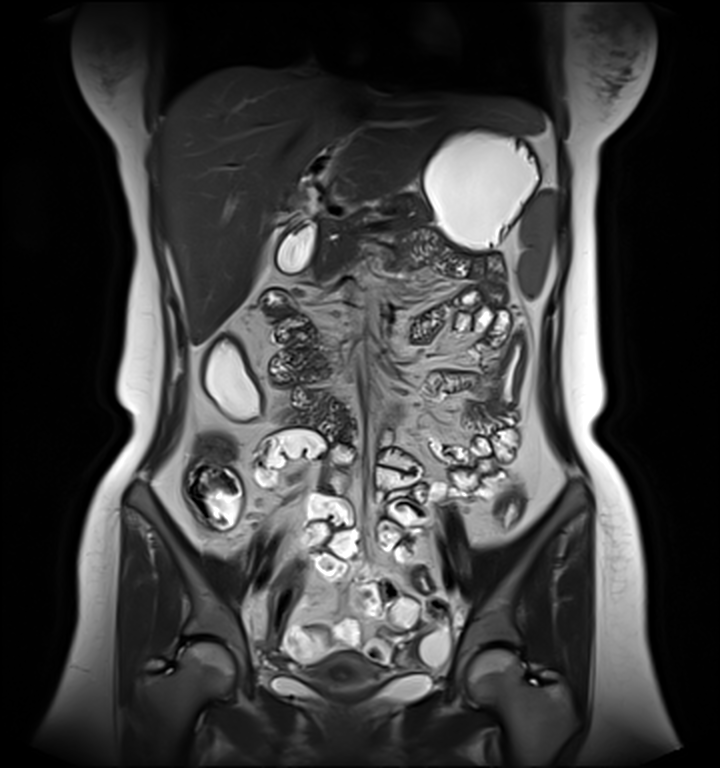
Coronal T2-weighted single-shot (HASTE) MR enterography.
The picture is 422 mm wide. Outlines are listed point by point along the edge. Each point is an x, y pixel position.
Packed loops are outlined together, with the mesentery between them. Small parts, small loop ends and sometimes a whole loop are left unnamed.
The slice passes through the stomach on the left side, the duodenum on both sides, the small intestine on both sides, the cecum on the right side, the ascending colon on the right side, the transverse colon on both sides and the sigmoid colon on both sides.
Stomach: outline 470,124 521,134 535,150 541,166 541,185 513,229 495,249 481,253 454,247 430,227 432,216 420,191 428,150 452,128.
Duodenum, 2 separate parts: outline 314,214 321,218 321,245 313,265 297,275 280,273 274,267 276,240 294,224 311,220; outline 404,228 421,228 425,261 407,277 394,277 388,270 392,260 397,262 406,253 403,247 398,247 396,237.
The small intestine appears in 4 parts: outline 268,286 289,290 301,313 315,324 319,339 329,342 339,356 337,373 303,387 325,388 357,422 357,435 351,440 355,461 343,471 351,476 345,497 355,508 359,547 355,557 347,560 347,571 335,583 322,579 314,569 302,537 302,522 306,519 304,498 308,490 316,489 320,464 303,457 288,461 279,472 279,485 273,491 264,491 250,479 254,446 274,428 284,427 278,416 290,407 290,390 272,387 266,375 268,360 276,350 270,341 272,330 268,326 272,324 258,309 256,296; outline 358,576 391,576 418,602 426,598 445,598 449,602 453,653 439,673 432,673 419,661 409,667 382,671 355,651 332,655 313,667 300,667 278,651 284,634 294,624 337,624 346,616 355,616 361,624 362,642 375,636 380,626 389,626 385,619 364,615 350,605 348,582; outline 466,400 497,400 519,416 515,425 521,437 515,461 499,466 507,470 507,477 503,489 491,499 450,499 439,505 426,505 429,521 417,536 407,561 396,565 392,559 394,550 382,551 374,541 374,526 378,514 384,511 383,503 372,501 370,474 376,459 376,438 384,426 389,426 395,432 393,445 425,466 423,481 431,486 432,482 446,479 448,466 430,453 426,436 431,434 442,444 469,446 472,436 480,433 479,429 468,429 460,423; outline 424,228 433,230 460,252 501,252 505,256 509,278 505,307 513,318 509,335 499,353 479,372 477,383 469,391 452,391 437,403 418,393 420,382 436,368 477,370 468,344 480,334 456,333 450,321 429,347 410,343 410,320 416,314 449,300 472,283 442,279 424,265.
Cecum: outline 192,508 243,508 245,513 229,531 208,531 194,519 190,513.
The ascending colon occupies outline 202,432 225,432 237,442 239,455 233,463 247,492 245,507 190,509 186,505 180,491 182,472.
Transverse colon, 2 separate parts: outline 222,332 233,332 243,342 253,375 265,396 265,413 253,423 234,423 210,403 200,387 202,352; outline 520,328 527,334 527,365 523,385 519,388 519,411 510,411 492,395 492,388 512,336.
The sigmoid colon appears in 3 parts: outline 296,556 305,560 305,589 287,620 281,643 274,651 274,646 266,643 266,592 288,560; outline 412,564 425,564 429,568 429,577 435,584 431,595 420,595 408,583 406,570; outline 510,484 521,486 529,499 527,511 511,527 504,527 494,517 492,508.